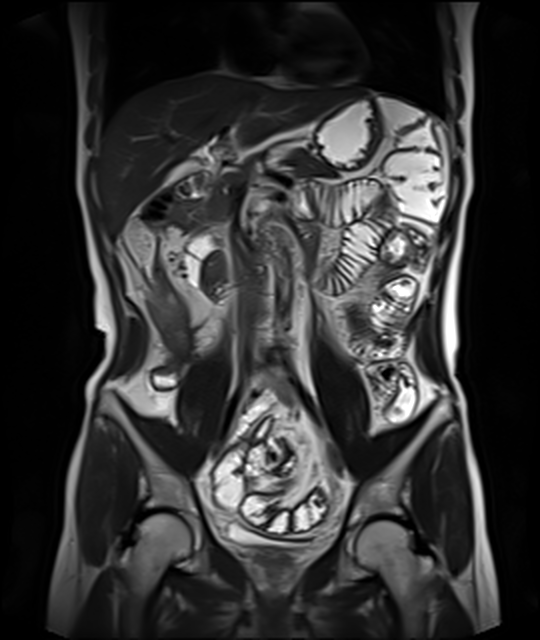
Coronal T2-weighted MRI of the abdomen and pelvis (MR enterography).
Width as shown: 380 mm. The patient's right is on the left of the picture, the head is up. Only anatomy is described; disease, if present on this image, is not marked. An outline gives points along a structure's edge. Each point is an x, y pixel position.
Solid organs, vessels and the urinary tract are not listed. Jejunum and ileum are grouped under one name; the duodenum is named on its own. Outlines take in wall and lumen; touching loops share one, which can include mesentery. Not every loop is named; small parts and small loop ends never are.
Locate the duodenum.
Outline (196, 170) (207, 170) (211, 174) (211, 185) (203, 199) (178, 203) (157, 225) (150, 225) (140, 217) (142, 206) (152, 196).
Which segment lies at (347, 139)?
Stomach.
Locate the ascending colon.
Outline (132, 216) (139, 216) (149, 224) (159, 240) (159, 255) (165, 260) (173, 285) (187, 304) (193, 330) (189, 339) (174, 337) (164, 341) (148, 315) (146, 284) (122, 249) (122, 228).
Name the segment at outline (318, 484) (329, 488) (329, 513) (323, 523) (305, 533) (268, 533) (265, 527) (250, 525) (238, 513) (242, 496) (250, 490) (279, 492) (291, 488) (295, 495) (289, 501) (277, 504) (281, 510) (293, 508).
Sigmoid colon.
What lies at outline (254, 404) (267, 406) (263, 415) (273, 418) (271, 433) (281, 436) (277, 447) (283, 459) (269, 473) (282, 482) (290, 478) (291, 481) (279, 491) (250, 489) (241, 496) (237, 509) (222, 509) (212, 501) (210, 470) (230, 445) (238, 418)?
Small intestine (jejunum and ileum).
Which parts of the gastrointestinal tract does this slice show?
This slice shows the stomach on the patient's left, the duodenum on the patient's right, the small intestine (jejunum and ileum) on both sides of the midline, the cecum on the patient's right, the ascending colon on the patient's right, the transverse colon on both sides of the midline, the descending colon on the patient's left and the sigmoid colon.